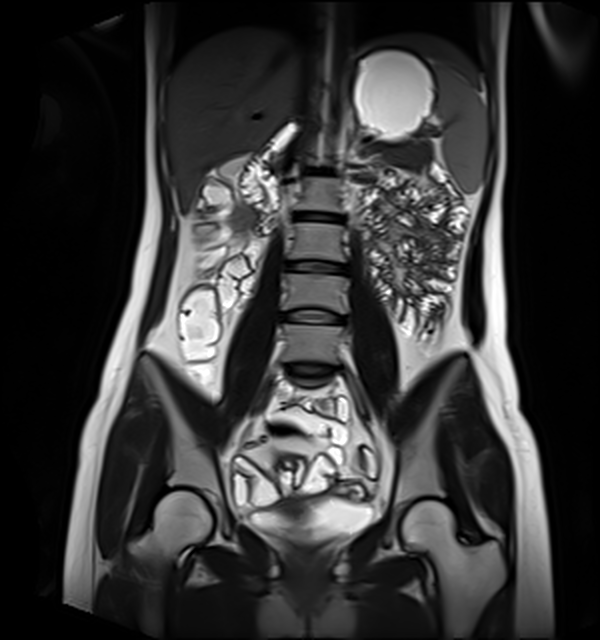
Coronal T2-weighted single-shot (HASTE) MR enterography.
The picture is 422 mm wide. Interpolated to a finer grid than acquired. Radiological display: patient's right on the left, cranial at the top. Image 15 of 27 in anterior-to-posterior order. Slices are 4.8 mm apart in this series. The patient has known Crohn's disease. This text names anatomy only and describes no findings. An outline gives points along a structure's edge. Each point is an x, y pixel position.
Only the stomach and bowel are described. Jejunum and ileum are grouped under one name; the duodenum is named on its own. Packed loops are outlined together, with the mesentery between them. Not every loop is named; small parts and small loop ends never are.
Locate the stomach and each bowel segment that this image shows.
Seen on this image: the stomach to the left of the midline, the duodenum, the small intestine on both sides of the midline, the ascending colon to the right of the midline, the transverse colon to the right of the midline, the descending colon to the left of the midline and the sigmoid colon on both sides of the midline.
The stomach lies at outline (384, 46) (405, 48) (417, 54) (429, 64) (435, 76) (437, 95) (433, 113) (421, 129) (403, 143) (384, 143) (368, 135) (356, 123) (348, 95) (356, 60) (362, 54).
Duodenum: outline (288, 120) (297, 120) (299, 131) (271, 164) (281, 200) (277, 221) (267, 237) (258, 237) (254, 235) (258, 214) (251, 205) (240, 199) (236, 183) (238, 174) (246, 160) (261, 150) (266, 140).
The small intestine appears in 3 parts: outline (250, 240) (261, 242) (261, 257) (255, 270) (253, 291) (241, 305) (222, 311) (216, 289) (220, 266) (224, 260) (241, 252); outline (280, 386) (289, 386) (296, 400) (302, 396) (327, 398) (338, 394) (349, 400) (349, 441) (343, 448) (345, 461) (339, 470) (339, 479) (323, 493) (290, 493) (269, 507) (238, 505) (232, 497) (230, 483) (232, 458) (236, 454) (247, 456) (271, 476) (272, 466) (280, 454) (301, 454) (311, 460) (330, 445) (327, 437) (304, 437) (291, 423) (268, 421) (264, 417); outline (380, 168) (393, 168) (424, 186) (432, 182) (439, 184) (452, 200) (463, 200) (469, 208) (453, 289) (425, 320) (423, 327) (409, 337) (398, 329) (368, 277) (364, 232) (358, 217) (358, 192) (374, 179), excluding the area inside outline (396, 266) (405, 270) (403, 272) (403, 277) (401, 278) (401, 287) (396, 287) (396, 284) (394, 283) (394, 278) (396, 277) (394, 268).
The ascending colon is seen at outline (200, 272) (213, 274) (211, 283) (217, 294) (223, 324) (207, 379) (200, 379) (188, 371) (178, 347) (176, 331) (178, 302) (182, 294) (196, 283).
The transverse colon lies at outline (210, 174) (215, 174) (233, 188) (233, 209) (227, 218) (231, 235) (227, 240) (227, 253) (213, 273) (198, 273) (198, 246) (192, 233) (194, 204) (200, 186).
The descending colon appears in 2 parts: outline (446, 298) (451, 300) (451, 313) (445, 320) (443, 335) (433, 347) (424, 347) (418, 343) (418, 334) (426, 320); outline (434, 162) (443, 168) (461, 197) (452, 197) (443, 185) (436, 183) (430, 177) (428, 170).
Sigmoid colon, 2 separate parts: outline (266, 424) (289, 424) (299, 435) (276, 437) (268, 433); outline (360, 444) (369, 446) (381, 460) (381, 473) (375, 481) (368, 479) (356, 465) (356, 448).